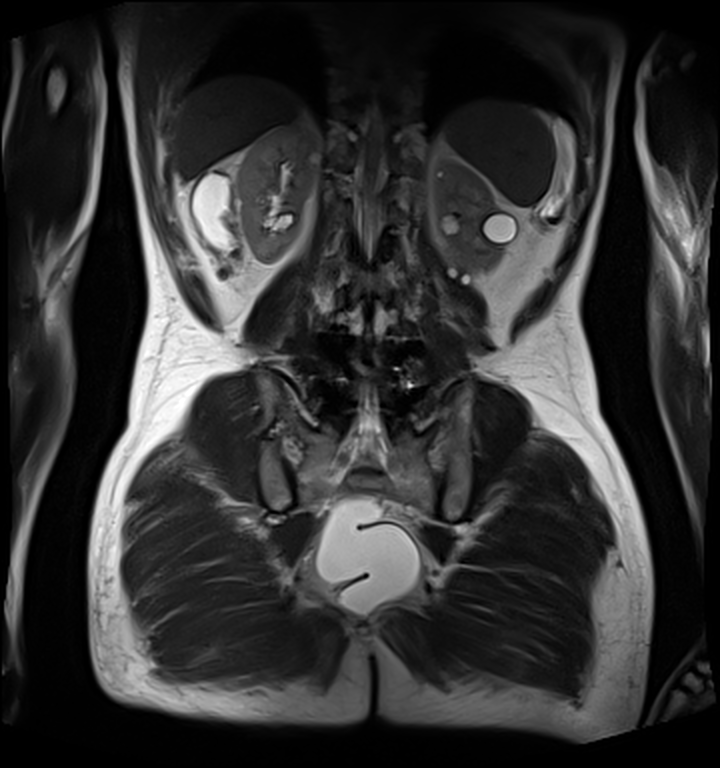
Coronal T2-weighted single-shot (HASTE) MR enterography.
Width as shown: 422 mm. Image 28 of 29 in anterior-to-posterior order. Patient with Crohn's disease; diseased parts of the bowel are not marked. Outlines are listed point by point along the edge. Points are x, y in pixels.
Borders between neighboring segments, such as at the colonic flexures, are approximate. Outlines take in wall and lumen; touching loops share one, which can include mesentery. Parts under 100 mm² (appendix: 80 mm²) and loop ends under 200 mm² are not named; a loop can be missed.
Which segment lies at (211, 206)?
Ascending colon.
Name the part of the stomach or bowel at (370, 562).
Rectum.
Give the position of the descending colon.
Outline 556,120 567,120 575,130 577,169 573,193 563,200 563,219 555,227 546,229 534,219 534,214 548,199 554,183 556,142 550,126.
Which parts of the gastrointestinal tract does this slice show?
The slice passes through the ascending colon on the right side, the descending colon on the left side and the rectum.